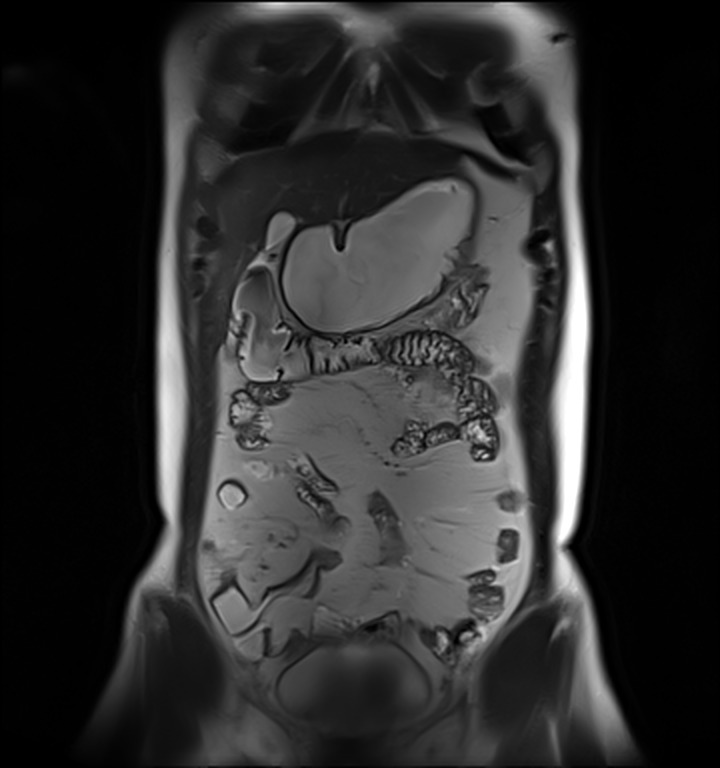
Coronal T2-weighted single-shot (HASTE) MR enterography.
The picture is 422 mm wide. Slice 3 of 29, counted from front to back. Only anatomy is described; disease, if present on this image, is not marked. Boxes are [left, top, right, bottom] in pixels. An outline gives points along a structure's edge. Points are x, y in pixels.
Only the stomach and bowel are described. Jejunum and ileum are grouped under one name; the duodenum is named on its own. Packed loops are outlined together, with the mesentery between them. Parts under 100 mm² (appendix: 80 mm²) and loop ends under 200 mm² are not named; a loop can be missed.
Seen on this image: the stomach on both sides of the midline, the small intestine (jejunum and ileum) on both sides of the midline, the ascending colon on the patient's right and the transverse colon on both sides of the midline.
{"stomach": "box [278, 174, 479, 335]", "small intestine (jejunum and ileum)": "outline 322,548 333,550 339,556 339,563 331,571 321,572 321,593 315,599 296,599 290,595 272,603 261,618 264,624 305,630 312,610 318,604 327,604 356,622 397,610 425,624 422,628 451,630 458,620 469,620 474,615 466,603 468,588 474,585 468,581 468,576 480,570 497,574 495,583 503,588 503,611 493,621 477,618 477,641 463,648 455,665 446,665 417,635 399,645 359,641 320,645 299,661 285,655 264,657 261,661 242,659 214,615 210,601 212,590 235,570 241,585 259,600 272,584 299,574 300,564; box [216, 478, 249, 511]; box [228, 382, 291, 451]; box [252, 458, 277, 477]; outline 294,454 311,456 315,465 337,484 339,491 333,498 333,505 349,520 349,527 343,535 328,537 316,514 298,499 294,491 296,478 284,469; outline 376,490 387,498 399,518 403,555 397,563 384,561 384,538 366,511 366,500; outline 414,328 447,330 476,358 489,362 489,373 476,371 475,375 491,386 499,404 493,417 501,447 493,461 476,463 465,439 434,445 411,457 396,457 390,451 390,444 404,431 408,420 428,424 458,421 456,400 435,381 424,377 404,387 389,369 374,365 380,359 378,344 388,336; box [496, 530, 517, 565]", "ascending colon": "outline 228,310 239,310 243,316 239,351 233,363 224,357", "transverse colon": "outline 248,264 265,264 273,272 283,317 296,332 310,338 367,334 377,344 377,363 310,377 303,383 248,381 236,365 244,316 239,309 230,309 232,288; outline 474,268 485,270 485,281 489,284 477,317 457,331 432,331 424,325 422,314 449,298 450,292"}